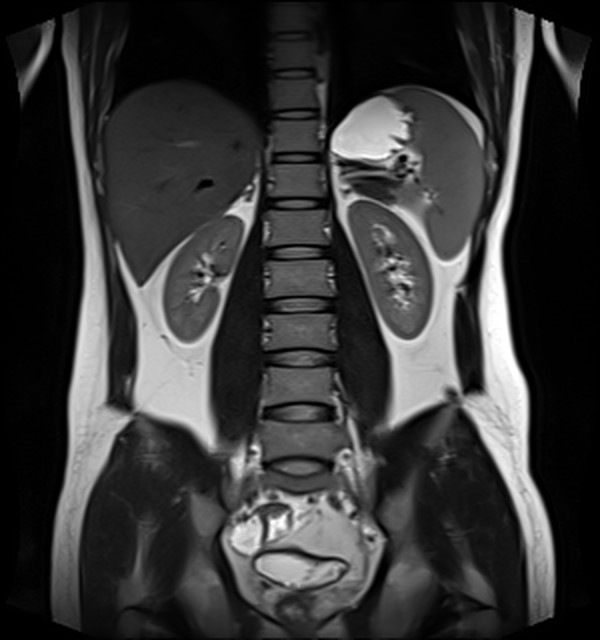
Coronal T2-weighted single-shot (HASTE) MR enterography.
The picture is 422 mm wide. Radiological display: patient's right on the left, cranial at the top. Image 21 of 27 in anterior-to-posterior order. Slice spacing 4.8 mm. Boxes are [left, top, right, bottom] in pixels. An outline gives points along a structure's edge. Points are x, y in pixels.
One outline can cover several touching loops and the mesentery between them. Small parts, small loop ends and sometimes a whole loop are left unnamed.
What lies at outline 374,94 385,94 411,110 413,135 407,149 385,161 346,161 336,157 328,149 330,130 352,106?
Stomach.
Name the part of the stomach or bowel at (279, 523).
Small intestine.
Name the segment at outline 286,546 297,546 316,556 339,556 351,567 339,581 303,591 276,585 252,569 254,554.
Sigmoid colon.
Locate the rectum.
Box [274, 592, 313, 629].
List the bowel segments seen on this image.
Seen on this image: the stomach to the left of the midline, the small intestine, the sigmoid colon on both sides of the midline and the rectum.